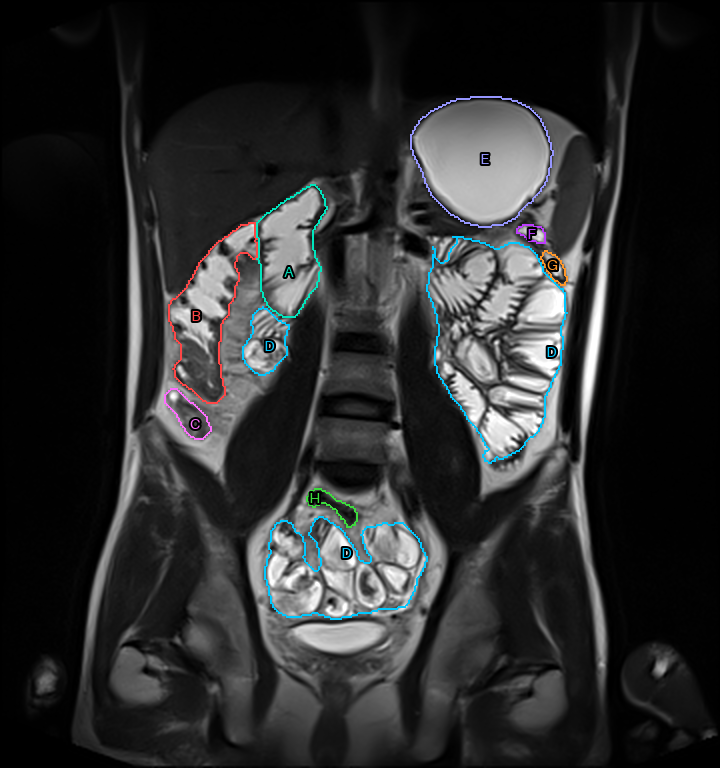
Magnetic resonance enterography at 3 T, coronal T2 HASTE, with regions outlined and lettered.
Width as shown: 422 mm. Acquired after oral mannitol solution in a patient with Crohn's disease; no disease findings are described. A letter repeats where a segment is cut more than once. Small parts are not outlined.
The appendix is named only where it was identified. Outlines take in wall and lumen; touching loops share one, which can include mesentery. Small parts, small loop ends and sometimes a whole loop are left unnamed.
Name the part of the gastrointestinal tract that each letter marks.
A: duodenum
B: ascending colon
C: cecum
D: small intestine
E: stomach
F: transverse colon
G: descending colon
H: sigmoid colon